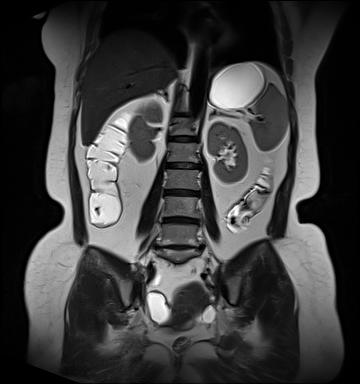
Coronal T2-weighted single-shot (HASTE) MR enterography.
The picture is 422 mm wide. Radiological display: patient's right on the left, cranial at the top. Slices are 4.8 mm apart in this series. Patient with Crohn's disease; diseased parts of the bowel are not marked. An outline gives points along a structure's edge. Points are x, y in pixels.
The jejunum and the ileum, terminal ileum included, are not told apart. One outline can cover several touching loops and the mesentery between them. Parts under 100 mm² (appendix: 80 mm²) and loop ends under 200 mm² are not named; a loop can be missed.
The slice passes through the stomach on the patient's left, the ascending colon on the patient's right, the descending colon on the patient's left, the sigmoid colon and the rectum.
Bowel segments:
- Stomach: outline 237,61 249,61 259,65 265,76 265,87 262,93 257,100 242,110 224,110 211,105 207,101 207,87 210,78 220,68
- Ascending colon: outline 125,112 132,113 134,117 129,128 127,149 118,162 117,184 122,201 121,214 118,221 112,226 96,227 90,223 87,214 89,183 86,177 84,153 94,141 101,128 107,122 117,118
- Descending colon: outline 268,158 273,159 273,186 263,208 259,213 256,213 250,218 247,227 242,231 229,231 225,225 227,208 254,183
- Sigmoid colon: outline 152,289 163,293 167,302 172,307 172,315 164,326 155,326 147,313 145,294
- Rectum: outline 189,319 193,320 193,326 189,330 182,331 173,330 171,328 172,325 180,325; outline 180,336 188,337 190,340 189,345 181,352 174,352 172,344 175,339